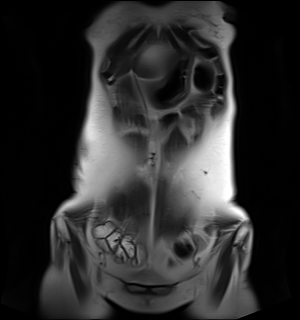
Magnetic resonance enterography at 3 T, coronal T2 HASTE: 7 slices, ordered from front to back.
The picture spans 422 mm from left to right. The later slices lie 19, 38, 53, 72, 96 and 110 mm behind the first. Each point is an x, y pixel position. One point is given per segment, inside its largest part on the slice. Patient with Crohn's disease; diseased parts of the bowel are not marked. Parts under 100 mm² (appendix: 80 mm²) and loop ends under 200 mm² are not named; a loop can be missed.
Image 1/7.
Stomach (171, 90), small intestine (101, 231), transverse colon (203, 78), sigmoid colon (184, 250).
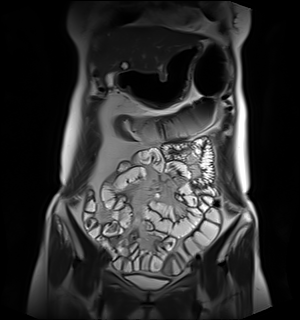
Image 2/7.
Stomach (157, 90), small intestine (206, 161), transverse colon (210, 76), sigmoid colon (210, 227).
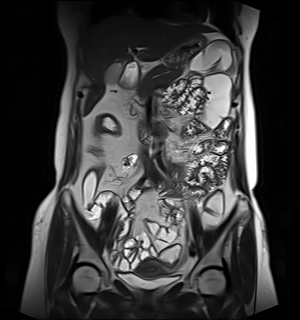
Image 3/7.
Stomach (182, 53), duodenum (130, 77), small intestine (97, 213), cecum (92, 149), ascending colon (97, 129), transverse colon (212, 62), descending colon (232, 69), sigmoid colon (214, 207).
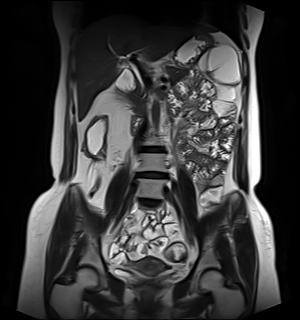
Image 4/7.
Stomach (189, 53), duodenum (126, 82), small intestine (226, 145), appendix (96, 187), cecum (93, 153), ascending colon (96, 133), transverse colon (226, 94), descending colon (230, 72), sigmoid colon (177, 252).
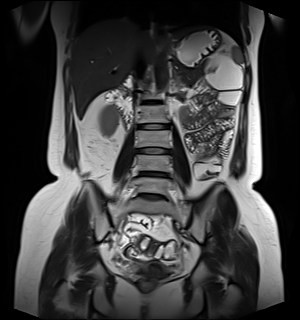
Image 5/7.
Stomach (189, 51), duodenum (119, 97), small intestine (228, 135), transverse colon (212, 63), descending colon (227, 79), sigmoid colon (167, 251), rectum (145, 285).
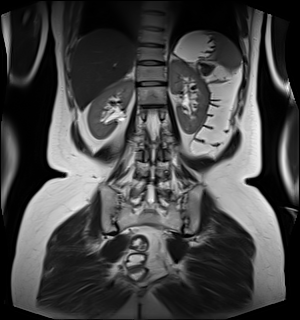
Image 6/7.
Stomach (191, 47), descending colon (223, 86), rectum (135, 263).
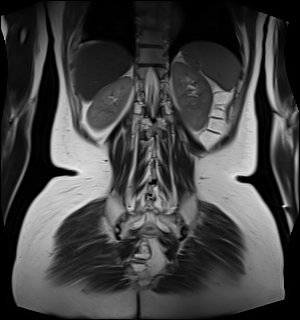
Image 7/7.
Descending colon (217, 120), rectum (143, 252).
Course from stomach to rectum: stomach on images 1, 2, 3, 4, 5 and 6; duodenum on images 3, 4 and 5; small intestine on images 1, 2, 3, 4 and 5; appendix on image 4; cecum on images 3 and 4; ascending colon on images 3 and 4; transverse colon on images 1, 2, 3, 4 and 5; descending colon on images 3, 4, 5, 6 and 7; sigmoid colon on images 1, 2, 3, 4 and 5; rectum on images 5, 6 and 7.